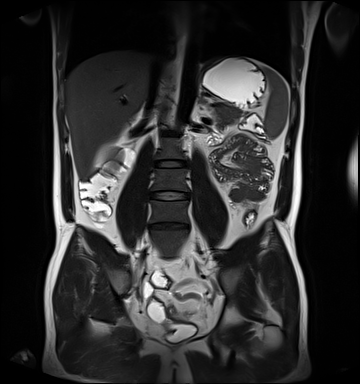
Coronal T2-weighted single-shot (HASTE) MR enterography.
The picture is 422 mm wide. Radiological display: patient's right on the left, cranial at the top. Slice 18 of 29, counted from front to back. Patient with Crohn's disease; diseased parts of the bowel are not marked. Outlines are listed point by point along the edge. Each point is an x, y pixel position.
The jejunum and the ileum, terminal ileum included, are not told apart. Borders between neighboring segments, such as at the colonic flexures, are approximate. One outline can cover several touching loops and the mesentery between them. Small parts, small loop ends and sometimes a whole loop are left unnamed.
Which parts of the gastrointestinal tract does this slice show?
This slice shows the stomach to the left of the midline, the small intestine on both sides of the midline, the ascending colon to the right of the midline, the transverse colon to the right of the midline, the descending colon to the left of the midline, the sigmoid colon and the rectum.
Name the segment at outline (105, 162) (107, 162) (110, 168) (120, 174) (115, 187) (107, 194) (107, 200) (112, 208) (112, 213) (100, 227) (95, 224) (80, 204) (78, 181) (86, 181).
Ascending colon.
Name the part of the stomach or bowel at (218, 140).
Small intestine.
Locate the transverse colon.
Outline (123, 148) (132, 149) (134, 157) (129, 167) (124, 172) (120, 173) (110, 167) (108, 162) (113, 159) (119, 150).
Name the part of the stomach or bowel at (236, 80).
Stomach.
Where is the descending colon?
Outline (250, 113) (256, 113) (261, 118) (265, 135) (271, 143) (270, 145) (259, 141) (252, 133) (238, 128) (240, 119); outline (255, 204) (258, 207) (257, 216) (252, 224) (246, 226) (242, 222) (242, 217) (246, 210).